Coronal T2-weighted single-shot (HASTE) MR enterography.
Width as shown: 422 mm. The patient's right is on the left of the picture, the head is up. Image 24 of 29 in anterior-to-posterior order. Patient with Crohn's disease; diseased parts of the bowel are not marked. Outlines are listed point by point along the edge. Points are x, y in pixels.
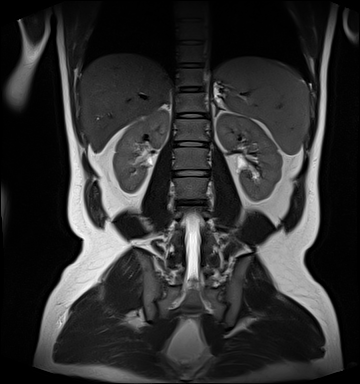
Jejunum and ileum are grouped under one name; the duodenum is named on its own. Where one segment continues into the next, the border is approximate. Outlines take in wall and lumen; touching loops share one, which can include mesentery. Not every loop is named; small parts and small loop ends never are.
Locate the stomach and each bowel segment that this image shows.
Seen on this image: the stomach on the patient's left and the rectum.
Stomach: outline 214,81 219,81 224,86 225,92 223,96 223,103 221,105 217,104 212,97 212,84.
The rectum lies at outline 188,319 196,323 200,337 205,345 205,350 201,358 196,362 180,364 166,356 166,350 177,328.